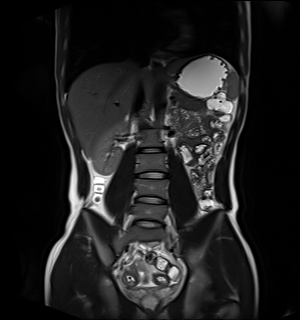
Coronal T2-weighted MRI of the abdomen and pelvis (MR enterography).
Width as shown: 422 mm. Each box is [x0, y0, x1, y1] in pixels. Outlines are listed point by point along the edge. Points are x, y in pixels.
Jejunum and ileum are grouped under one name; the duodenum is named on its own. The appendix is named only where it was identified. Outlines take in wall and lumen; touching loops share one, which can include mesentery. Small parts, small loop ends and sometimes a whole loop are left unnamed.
This slice shows the stomach on the left side, the small bowel on both sides, the ascending colon on the right side, the descending colon on the left side, the sigmoid colon and the rectum.
{"stomach": "box [175, 54, 228, 99]", "small bowel": "outline 139,243 150,247 157,246 158,253 155,251 150,251 145,258 136,259 133,263 134,271 137,273 138,281 134,285 126,285 123,281 123,276 126,272 130,272 130,266 126,265 122,261 122,259 132,253; box [152, 273, 169, 286]; box [171, 108, 223, 190]", "ascending colon": "box [92, 170, 106, 209]", "descending colon": "outline 212,174 213,176 213,180 211,181 213,187 213,204 210,207 200,207 198,204 198,199 201,194 201,191 208,185; outline 218,92 224,92 226,97 233,104 231,119 224,123 219,121 214,112 206,107 207,100 209,98 213,98; box [213, 141, 223, 154]", "sigmoid colon": "outline 150,252 155,252 161,255 167,261 168,260 171,264 179,268 179,278 176,284 171,284 171,279 165,274 166,273 163,270 161,271 157,269 154,265 147,263 143,259 147,257 147,255", "rectum": "box [140, 294, 160, 310]"}